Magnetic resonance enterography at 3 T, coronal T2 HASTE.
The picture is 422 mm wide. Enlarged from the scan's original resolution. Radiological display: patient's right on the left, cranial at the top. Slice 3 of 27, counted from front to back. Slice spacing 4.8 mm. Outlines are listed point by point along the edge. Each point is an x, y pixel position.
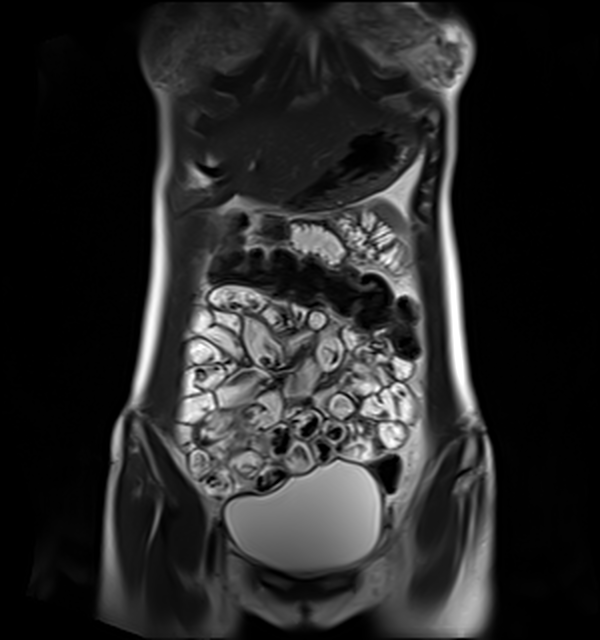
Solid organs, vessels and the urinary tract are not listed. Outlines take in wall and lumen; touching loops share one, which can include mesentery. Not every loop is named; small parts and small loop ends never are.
The slice passes through the stomach, the small bowel on both sides, the transverse colon on both sides and the sigmoid colon on the left side.
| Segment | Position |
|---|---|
| stomach | outline (378, 118) (402, 126) (417, 126) (421, 130) (421, 145) (415, 161) (399, 181) (327, 213) (301, 209) (286, 213) (280, 207) (286, 196) (318, 170) (337, 160) (344, 146) |
| small bowel | outline (212, 286) (251, 286) (276, 300) (299, 302) (304, 306) (321, 304) (334, 320) (340, 322) (353, 322) (366, 330) (385, 328) (393, 351) (415, 364) (415, 371) (407, 380) (415, 398) (415, 413) (407, 424) (405, 443) (397, 449) (386, 449) (365, 463) (334, 455) (307, 473) (288, 475) (277, 487) (265, 493) (248, 489) (223, 499) (208, 495) (188, 471) (186, 456) (174, 441) (174, 424) (182, 401) (182, 374) (186, 369) (184, 346) (192, 335) (190, 322) (204, 294); outline (374, 200) (387, 200) (405, 222) (405, 229) (395, 232) (405, 246) (399, 275) (377, 263) (346, 261) (341, 267) (328, 267) (321, 257) (292, 247) (287, 239) (264, 239) (256, 233) (264, 214) (274, 218) (285, 216) (290, 222) (294, 218) (333, 220) (346, 208) (363, 208) |
| transverse colon | outline (230, 208) (239, 208) (249, 216) (246, 244) (287, 244) (294, 250) (321, 258) (328, 268) (351, 266) (358, 272) (379, 274) (389, 284) (394, 300) (398, 296) (411, 296) (419, 306) (417, 335) (421, 340) (421, 357) (412, 361) (396, 353) (383, 323) (377, 327) (362, 327) (349, 317) (334, 315) (329, 305) (304, 305) (299, 301) (276, 299) (251, 285) (210, 283) (206, 268) (214, 257) (212, 242) (220, 235) (222, 218) |
| sigmoid colon | outline (388, 452) (401, 454) (405, 464) (399, 487) (393, 493) (386, 493) (378, 485) (368, 467) (372, 460) |